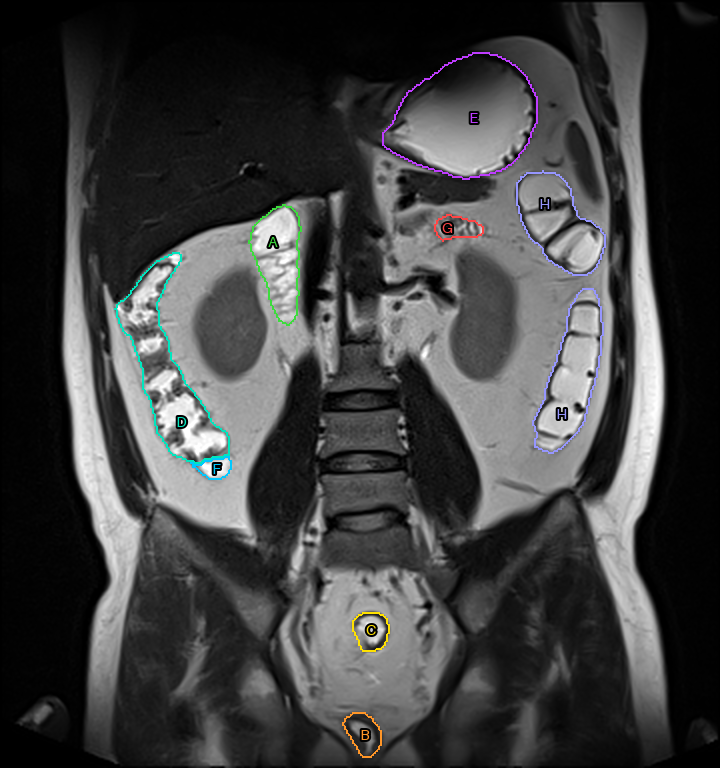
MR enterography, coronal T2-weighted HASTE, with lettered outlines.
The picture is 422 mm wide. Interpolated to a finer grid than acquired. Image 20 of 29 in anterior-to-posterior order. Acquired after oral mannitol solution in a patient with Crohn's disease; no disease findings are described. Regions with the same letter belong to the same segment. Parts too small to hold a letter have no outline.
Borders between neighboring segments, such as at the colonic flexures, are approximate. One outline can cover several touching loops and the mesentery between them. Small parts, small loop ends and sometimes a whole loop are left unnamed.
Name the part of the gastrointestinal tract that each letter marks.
A: duodenum
B: rectum
C: sigmoid colon
D: ascending colon
E: stomach
F: cecum
G: small intestine
H: descending colon